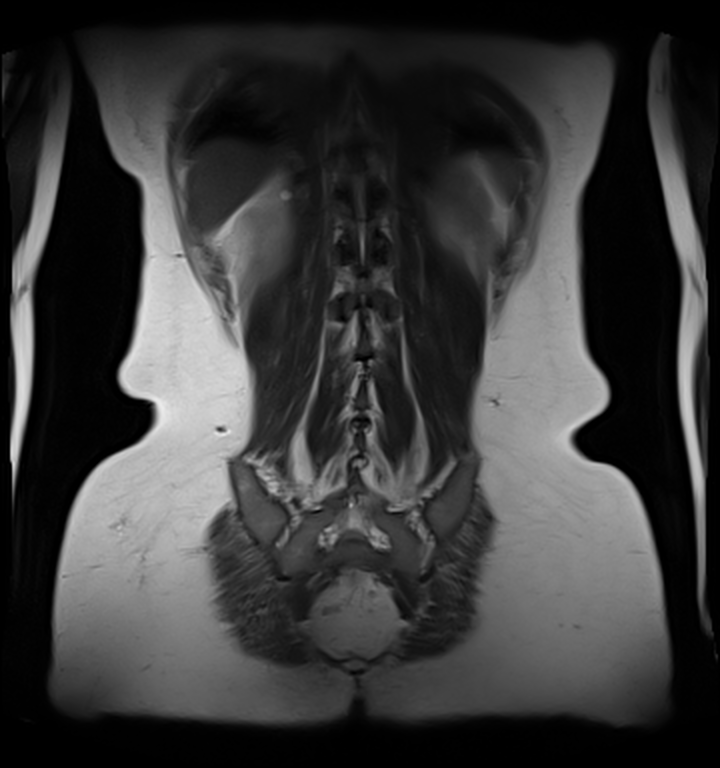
Magnetic resonance enterography at 3 T, coronal T2 HASTE.
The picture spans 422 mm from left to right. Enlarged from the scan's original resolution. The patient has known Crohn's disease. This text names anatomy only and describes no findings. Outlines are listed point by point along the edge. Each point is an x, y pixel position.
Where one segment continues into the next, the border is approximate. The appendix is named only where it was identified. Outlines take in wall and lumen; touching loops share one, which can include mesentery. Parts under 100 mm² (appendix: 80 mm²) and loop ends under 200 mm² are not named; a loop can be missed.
This image shows no part of the stomach, small intestine, colon or rectum.